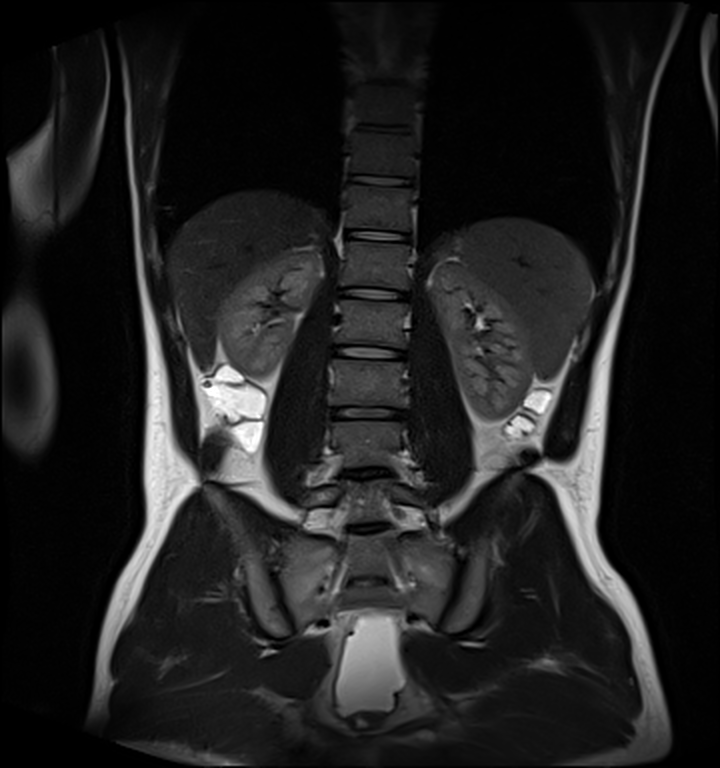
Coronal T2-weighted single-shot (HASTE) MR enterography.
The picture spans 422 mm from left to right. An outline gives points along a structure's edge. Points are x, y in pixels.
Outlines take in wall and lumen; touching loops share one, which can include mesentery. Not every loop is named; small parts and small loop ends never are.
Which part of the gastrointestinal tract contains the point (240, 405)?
Ascending colon.
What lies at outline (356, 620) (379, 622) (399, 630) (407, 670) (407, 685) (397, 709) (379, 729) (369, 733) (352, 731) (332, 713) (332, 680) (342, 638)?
Rectum.
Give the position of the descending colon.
Outline (538, 386) (553, 392) (549, 409) (529, 437) (506, 445) (500, 437) (502, 424) (520, 407) (526, 392).
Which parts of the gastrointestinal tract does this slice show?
Seen on this image: the ascending colon to the right of the midline, the descending colon to the left of the midline and the rectum.